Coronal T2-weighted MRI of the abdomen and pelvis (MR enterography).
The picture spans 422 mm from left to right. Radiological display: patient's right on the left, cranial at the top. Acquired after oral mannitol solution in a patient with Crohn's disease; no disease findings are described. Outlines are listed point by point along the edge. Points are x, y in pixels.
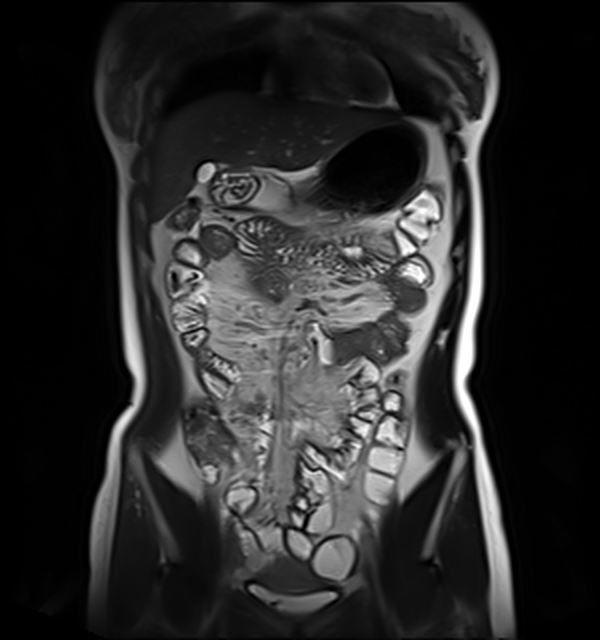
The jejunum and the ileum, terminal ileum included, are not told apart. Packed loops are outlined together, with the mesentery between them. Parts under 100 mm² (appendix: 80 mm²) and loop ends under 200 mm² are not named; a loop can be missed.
The stomach lies in 2 separate regions: outline 224,168 249,170 256,176 281,176 295,188 293,209 287,213 254,213 218,207 208,197 208,184 212,176; outline 392,120 407,120 425,136 427,167 419,187 401,205 379,217 355,221 344,219 335,223 318,217 316,204 304,201 302,190 318,173 328,150 360,130.
The small intestine (jejunum and ileum) lies in 3 separate regions: outline 252,216 271,216 286,226 297,228 304,236 339,238 350,232 359,232 367,239 363,245 346,247 343,253 348,258 357,258 364,250 373,250 382,242 389,242 400,258 421,254 433,268 433,283 425,290 425,307 415,315 402,313 399,316 411,328 407,353 381,370 381,415 359,459 349,468 343,481 332,481 327,471 320,471 298,459 304,442 325,450 330,445 330,436 344,425 348,413 348,402 340,393 340,386 350,377 350,372 339,365 322,365 313,351 306,351 306,324 315,320 326,332 331,332 377,320 394,307 381,283 375,279 366,279 357,285 338,283 331,291 320,289 315,293 294,287 287,295 270,297 254,287 248,268 235,249 219,261 212,261 205,268 209,294 207,347 241,368 241,381 233,393 221,401 204,397 206,394 194,373 194,358 184,349 180,334 172,327 164,270 172,259 174,244 186,236 195,236 200,226 219,224 231,230 236,222, not counting the area inside outline 288,270 315,270 315,273 302,273 301,275 294,275 291,271; outline 214,420 223,422 239,442 239,457 231,465 222,463 208,443 208,424; outline 262,408 271,410 275,431 263,479 257,484 259,499 243,521 255,530 264,513 264,506 271,504 277,521 287,524 288,504 296,491 294,472 297,472 313,486 319,496 319,503 305,518 305,529 315,538 315,545 309,557 303,561 289,553 254,553 244,557 226,515 224,492 228,484 238,478 251,482 258,477 252,438 256,431 256,412.
The cecum lies at outline 194,420 205,420 207,424 205,439 219,466 219,477 213,483 204,481 198,462 184,445 184,432 192,427.
The ascending colon lies at outline 200,400 211,402 217,408 219,417 213,421 194,419 191,427 184,429 180,421 182,406.
The transverse colon appears in 2 parts: outline 192,196 201,200 201,211 195,225 189,231 176,231 168,227 168,218; outline 426,184 437,188 443,204 443,217 429,239 419,248 419,253 400,257 389,241 382,241 373,249 364,249 357,257 348,257 344,253 350,246 363,246 370,236 393,230 396,218 400,215 400,206.
Descending colon: outline 396,368 403,368 409,374 405,386 407,411 411,418 409,455 391,503 377,521 370,521 362,513 364,500 360,491 364,454 374,426 382,415 380,396 384,378.
The sigmoid colon is seen at outline 296,460 323,472 335,486 335,525 329,533 349,534 359,552 355,573 345,581 316,577 308,565 308,558 320,541 310,531 310,514 318,507 320,494 300,475.